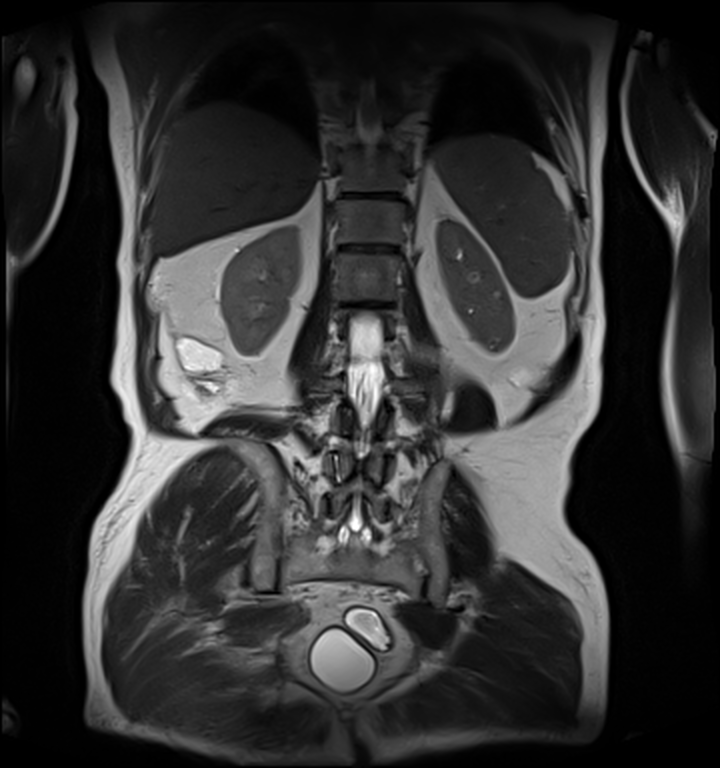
Coronal T2-weighted single-shot (HASTE) MR enterography.
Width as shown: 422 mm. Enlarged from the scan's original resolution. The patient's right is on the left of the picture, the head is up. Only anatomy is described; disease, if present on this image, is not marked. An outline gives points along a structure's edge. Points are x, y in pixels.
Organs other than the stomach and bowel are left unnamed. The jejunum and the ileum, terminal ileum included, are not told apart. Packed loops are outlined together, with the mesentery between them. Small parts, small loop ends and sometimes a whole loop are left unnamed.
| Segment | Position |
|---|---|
| cecum | outline 180,350 221,358 221,363 227,366 223,387 214,393 199,379 190,379 180,367 |
| ascending colon | outline 180,336 193,336 204,344 215,346 215,349 219,350 221,355 212,357 207,353 198,353 197,351 188,351 187,349 180,349 176,353 174,344 176,343 176,338 |
| sigmoid colon | outline 352,604 377,608 391,624 395,636 391,651 380,653 372,649 344,625 342,612 |
| rectum | outline 330,624 351,630 377,658 373,679 359,693 342,695 330,691 316,683 308,671 310,644 |